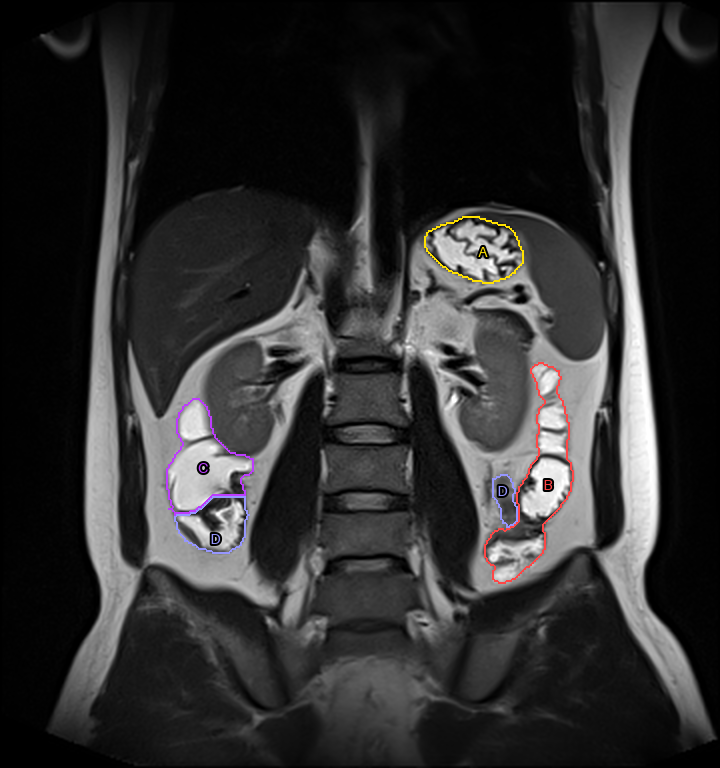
Coronal T2-weighted single-shot (HASTE) MR enterography, with lettered outlines.
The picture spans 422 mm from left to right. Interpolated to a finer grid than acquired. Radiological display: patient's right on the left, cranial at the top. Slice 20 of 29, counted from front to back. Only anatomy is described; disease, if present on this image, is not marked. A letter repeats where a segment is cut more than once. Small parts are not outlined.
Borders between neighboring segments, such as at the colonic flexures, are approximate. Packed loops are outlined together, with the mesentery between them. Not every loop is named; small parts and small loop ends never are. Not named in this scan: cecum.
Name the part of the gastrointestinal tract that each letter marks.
A: stomach
B: descending colon
C: ascending colon
D: small intestine (jejunum and ileum)